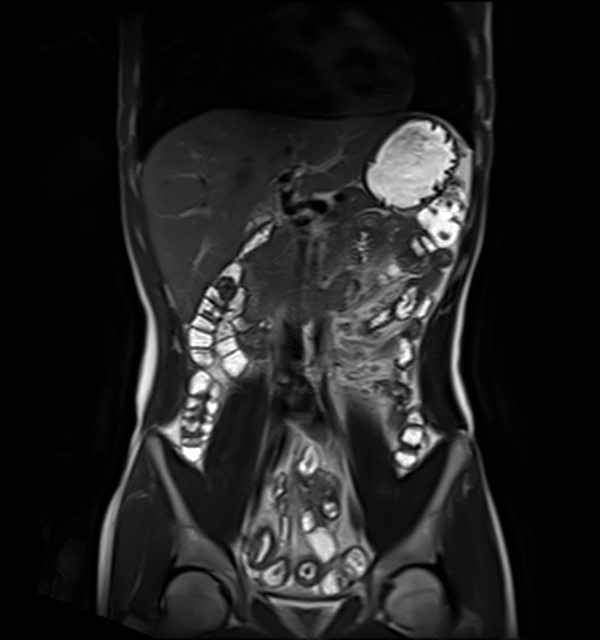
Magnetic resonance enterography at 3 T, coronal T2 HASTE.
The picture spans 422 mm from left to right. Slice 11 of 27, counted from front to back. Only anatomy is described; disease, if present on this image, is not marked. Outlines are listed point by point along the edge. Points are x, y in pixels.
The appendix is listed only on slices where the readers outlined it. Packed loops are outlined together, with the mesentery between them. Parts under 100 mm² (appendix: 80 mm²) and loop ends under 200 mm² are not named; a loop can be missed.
Stomach and bowel:
- Stomach: outline 410,116 427,116 441,122 457,142 459,163 453,177 427,203 413,209 388,209 378,205 364,189 362,170 378,142 396,124
- Duodenum: outline 272,216 277,222 277,229 271,241 254,251 242,263 238,259 238,252 248,232; outline 274,312 281,314 283,318 281,329 264,331 256,325 256,318 260,316 269,318 270,314; outline 330,278 317,304 317,315 307,321 300,321 295,315 286,313 286,302 300,288 319,286; outline 338,226 345,228 347,241 337,258 335,269 324,271 320,269 318,262 324,255 332,230
- Small intestine: outline 306,446 313,446 317,450 321,471 331,474 339,484 341,511 339,517 329,524 337,542 337,551 329,558 329,565 319,574 323,583 314,581 308,589 298,585 300,582 296,579 296,574 292,573 283,582 283,587 268,587 260,581 258,570 250,563 254,551 252,536 258,528 269,526 275,539 278,539 280,512 274,501 274,488 280,472 287,474 287,489 283,499 285,513 291,522 291,533 287,545 276,545 269,559 275,560 283,556 293,570 300,560 312,555 298,520 306,506 315,506 320,501 322,492 317,485 306,487 294,469 296,460; outline 340,272 347,274 355,282 357,293 349,309 338,309 330,313 324,307 324,296 334,276; outline 364,212 395,212 411,220 413,233 407,245 400,247 386,243 362,261 352,249 352,236 358,218; outline 440,248 449,248 453,259 443,270 441,281 433,292 433,305 423,320 423,329 415,346 415,359 409,366 413,407 405,414 403,425 394,429 388,423 392,398 374,389 378,380 394,377 394,350 386,343 385,333 366,333 364,322 376,310 387,306 402,291 404,280
- Ascending colon: outline 228,260 239,260 243,264 243,277 231,301 221,308 221,321 213,326 211,351 215,361 207,371 219,382 219,393 215,398 217,411 213,416 215,425 207,434 203,453 188,461 176,443 176,422 182,415 188,393 186,380 198,369 188,359 186,328 194,315 202,288 212,283 216,272
- Transverse colon: outline 242,278 249,292 247,313 255,320 253,331 241,336 243,349 251,358 251,367 243,377 228,379 220,371 220,358 212,351 212,340 214,326 222,321 222,308 232,301 242,285; outline 456,178 463,182 467,192 467,217 457,241 451,247 434,251 407,277 395,283 384,281 384,266 420,229 416,210
- Sigmoid colon: outline 350,546 359,546 367,552 371,558 369,573 335,597 319,593 312,595 310,588 314,582 324,583 320,574 330,565 330,558; outline 412,408 421,410 425,416 427,445 419,452 415,465 402,473 392,456 398,447 398,432 406,421 406,414